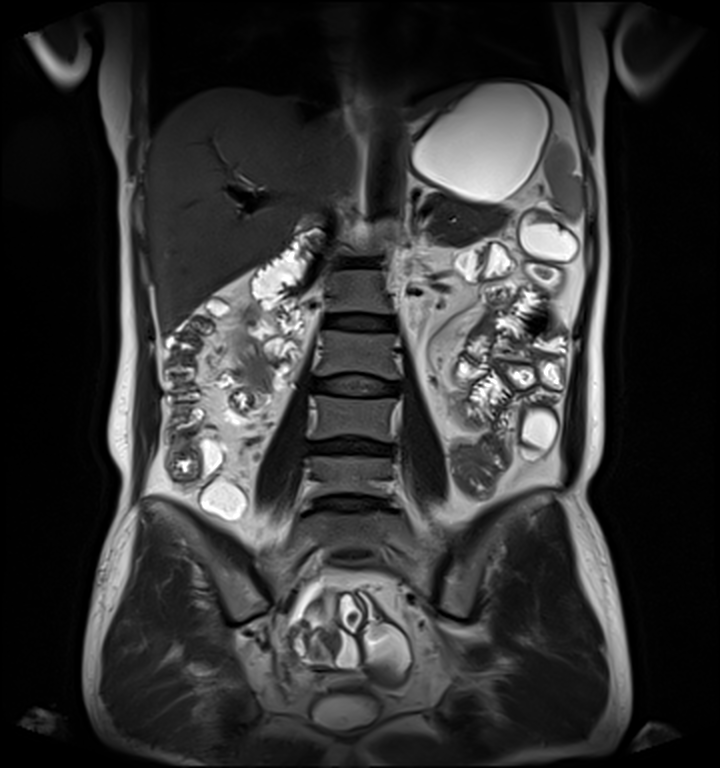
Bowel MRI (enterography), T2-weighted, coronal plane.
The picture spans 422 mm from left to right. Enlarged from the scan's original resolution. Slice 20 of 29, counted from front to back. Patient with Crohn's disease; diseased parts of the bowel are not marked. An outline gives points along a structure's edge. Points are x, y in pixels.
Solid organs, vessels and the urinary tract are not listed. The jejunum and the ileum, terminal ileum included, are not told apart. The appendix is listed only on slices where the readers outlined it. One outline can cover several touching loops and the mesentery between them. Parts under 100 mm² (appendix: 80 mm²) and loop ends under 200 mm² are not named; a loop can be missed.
The slice passes through the stomach on the patient's left, the duodenum on the patient's right, the small intestine on both sides of the midline, the ascending colon on the patient's right, the descending colon on the patient's left, the sigmoid colon and the rectum.
{"stomach": "outline (486, 78) (529, 82) (545, 96) (553, 114) (553, 127) (535, 173) (513, 197) (499, 205) (466, 203) (436, 189) (418, 179) (408, 161) (412, 140) (430, 118) (472, 84)", "duodenum": "outline (310, 226) (319, 226) (321, 237) (311, 246) (305, 277) (293, 290) (303, 306) (303, 327) (297, 335) (284, 335) (268, 310) (258, 307) (250, 297) (248, 282) (258, 266) (283, 250) (298, 230)", "small intestine": "outline (222, 472) (235, 480) (247, 494) (247, 509) (235, 521) (228, 521) (223, 515) (216, 517) (200, 507) (202, 492); outline (222, 372) (229, 372) (248, 390) (269, 398) (253, 414) (251, 421) (241, 427) (232, 425) (226, 413) (232, 402) (228, 397) (230, 392) (218, 387); outline (260, 308) (267, 310) (269, 321) (281, 328) (286, 338) (297, 340) (301, 350) (295, 371) (291, 372) (285, 389) (279, 393) (270, 387) (276, 372) (266, 359) (264, 348) (254, 343) (244, 331) (246, 314); outline (314, 582) (321, 584) (323, 599) (319, 609) (310, 609) (307, 617) (324, 628) (336, 627) (334, 610) (338, 592) (355, 590) (355, 595) (363, 602) (365, 621) (357, 634) (363, 671) (342, 673) (310, 667) (290, 649) (286, 637) (288, 616) (300, 590); outline (480, 240) (505, 244) (515, 260) (513, 277) (531, 284) (547, 298) (547, 305) (529, 316) (527, 331) (534, 336) (547, 334) (554, 327) (555, 318) (567, 334) (563, 391) (555, 399) (530, 401) (519, 410) (517, 423) (507, 436) (511, 463) (495, 482) (491, 495) (483, 499) (460, 489) (450, 457) (454, 444) (477, 442) (484, 433) (481, 429) (466, 429) (452, 413) (454, 400) (464, 395) (464, 390) (452, 381) (452, 368) (468, 332) (484, 313) (480, 286) (464, 281) (452, 260) (460, 248)", "ascending colon": "outline (196, 314) (215, 324) (213, 333) (199, 338) (201, 347) (193, 356) (197, 362) (195, 383) (201, 390) (197, 405) (205, 410) (203, 423) (215, 426) (225, 444) (223, 471) (201, 492) (199, 503) (198, 488) (182, 487) (172, 481) (164, 467) (168, 449) (166, 426) (172, 410) (166, 401) (170, 386) (162, 375) (162, 364) (170, 355) (164, 338) (181, 332)", "descending colon": "outline (540, 202) (553, 208) (555, 219) (569, 228) (579, 242) (575, 259) (563, 266) (563, 287) (553, 297) (546, 297) (524, 277) (524, 254) (516, 239) (520, 214); outline (540, 402) (555, 408) (559, 416) (559, 433) (551, 451) (543, 459) (524, 461) (518, 453) (516, 439) (518, 414) (526, 404); outline (542, 306) (547, 306) (553, 312) (553, 327) (547, 333) (534, 335) (528, 331) (526, 324) (530, 316)", "sigmoid colon": "outline (358, 588) (369, 592) (377, 605) (405, 630) (373, 657) (363, 661) (358, 634) (366, 621) (366, 606) (356, 595)", "rectum": "outline (344, 686) (361, 686) (381, 700) (383, 707) (377, 721) (347, 737) (314, 729) (308, 719) (308, 704) (312, 698) (330, 688); outline (402, 634) (407, 634) (411, 640) (413, 667) (401, 687) (390, 689) (372, 681) (362, 662) (373, 658)"}